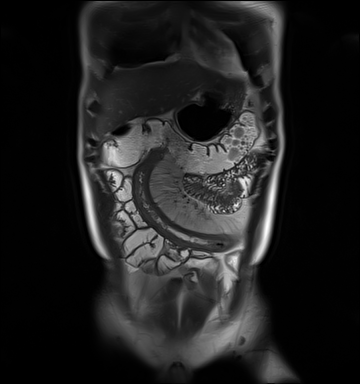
Coronal T2-weighted MRI of the abdomen and pelvis (MR enterography).
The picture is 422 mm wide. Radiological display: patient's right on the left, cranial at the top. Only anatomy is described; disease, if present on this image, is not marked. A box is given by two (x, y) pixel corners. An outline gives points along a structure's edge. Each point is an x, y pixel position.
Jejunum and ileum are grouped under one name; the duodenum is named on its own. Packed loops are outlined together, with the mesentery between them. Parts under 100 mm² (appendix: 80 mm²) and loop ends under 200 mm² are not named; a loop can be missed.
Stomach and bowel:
- Stomach: box (172, 78)-(244, 141)
- Jejunum/ileum: outline (160, 145) (165, 148) (165, 151) (150, 174) (149, 191) (162, 212) (170, 220) (185, 229) (209, 235) (227, 234) (236, 239) (235, 244) (228, 249) (211, 253) (212, 257) (209, 258) (203, 267) (197, 271) (197, 281) (193, 284) (183, 276) (178, 268) (162, 275) (147, 273) (140, 269) (130, 271) (122, 255) (122, 239) (116, 234) (114, 226) (115, 200) (107, 187) (103, 171) (108, 168) (117, 167) (124, 175) (128, 176) (133, 173) (136, 164) (150, 149); outline (254, 150) (260, 154) (260, 165) (255, 176) (251, 193) (242, 199) (240, 208) (234, 213) (207, 213) (202, 202) (191, 197) (184, 191) (182, 178) (186, 172) (198, 175) (216, 174) (231, 168) (245, 155)
- Transverse colon: outline (249, 98) (254, 102) (260, 134) (242, 158) (227, 169) (211, 174) (188, 172) (182, 168) (179, 161) (169, 152) (164, 144) (149, 147) (137, 163) (127, 167) (108, 166) (101, 161) (102, 144) (107, 139) (114, 137) (113, 133) (116, 129) (124, 123) (139, 124) (151, 117) (167, 120) (173, 129) (189, 142) (216, 143) (235, 121) (238, 115) (246, 108)
- Descending colon: box (225, 252)-(240, 272)
- Sigmoid colon: outline (211, 258) (218, 260) (220, 264) (220, 270) (215, 278) (216, 280) (221, 279) (222, 281) (222, 290) (220, 294) (214, 285) (204, 286) (199, 280) (199, 270) (201, 270)